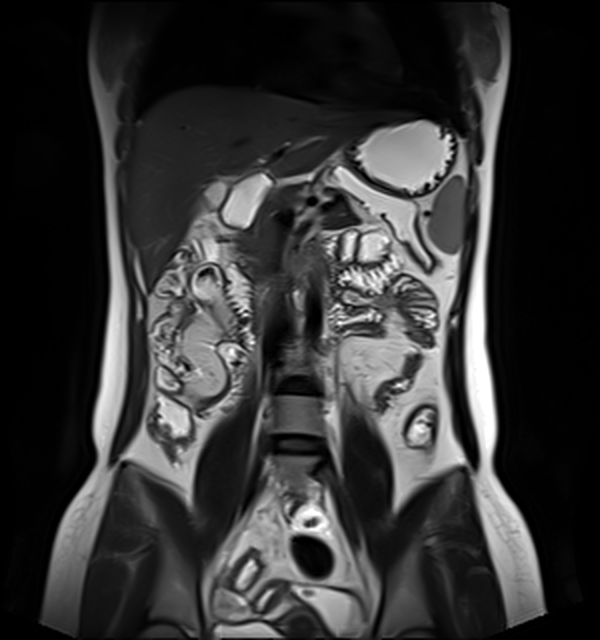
Coronal T2-weighted MRI of the abdomen and pelvis (MR enterography).
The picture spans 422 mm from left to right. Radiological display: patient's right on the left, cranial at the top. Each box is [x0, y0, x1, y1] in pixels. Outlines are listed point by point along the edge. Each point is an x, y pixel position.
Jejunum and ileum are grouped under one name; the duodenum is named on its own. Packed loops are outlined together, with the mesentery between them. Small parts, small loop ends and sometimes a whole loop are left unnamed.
The slice passes through the stomach to the left of the midline, the duodenum on both sides of the midline, the small intestine on both sides of the midline, the appendix to the right of the midline, the ascending colon to the right of the midline, the transverse colon on both sides of the midline, the descending colon to the left of the midline and the sigmoid colon.
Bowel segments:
- Stomach: box [344, 118, 457, 197]
- Duodenum: box [218, 172, 275, 231]; outline 230,262 245,264 247,275 258,282 266,276 273,278 280,268 287,270 289,274 287,281 277,282 275,289 267,296 263,309 254,309 251,319 247,321 236,317 224,297 224,268; outline 346,230 357,230 351,259 340,259 335,271 331,265 316,267 308,263 303,273 292,273 290,266 296,259 292,254 310,238 325,238
- Small intestine: outline 204,262 221,266 223,299 240,326 253,326 255,345 249,352 245,375 239,376 231,409 217,419 194,417 193,441 178,445 168,441 168,434 158,423 154,407 158,388 154,383 154,362 148,340 152,322 174,296 190,285 196,266, minus the area inside outline 206,308 209,308 213,321 225,332 213,344 213,351 225,370 227,385 192,411 188,402 176,392 184,391 186,382 200,371 200,364 182,347 182,338; outline 248,546 257,548 261,558 261,569 253,581 239,592 245,596 250,606 252,600 260,595 264,582 285,580 289,583 277,605 269,611 258,613 257,619 252,619 245,625 218,621 210,615 212,594 216,593 216,588 227,588 236,593 230,578 236,558; box [282, 496, 329, 531]; outline 370,228 387,232 393,249 403,260 401,269 431,288 439,304 435,345 431,349 419,350 423,354 423,365 415,374 413,385 405,393 396,395 383,413 372,409 374,392 382,382 402,373 406,354 416,347 406,335 404,318 396,311 391,299 380,297 369,303 385,314 383,337 334,337 328,319 338,295 334,283 338,264 340,260 354,257 358,232
- Appendix: outline 154,440 156,442 161,442 162,440 164,442 171,442 179,452 179,461 181,462 181,465 179,467 174,467 168,457 168,450 165,447 160,449 154,443
- Ascending colon: outline 148,410 157,414 157,423 167,434 167,441 156,441 146,435 144,414; outline 158,278 167,280 181,291 169,301 154,295 152,284
- Transverse colon: outline 190,238 217,238 221,251 217,261 196,265 187,287 180,289 160,276 168,267 172,254; outline 328,164 345,166 362,184 372,190 415,200 419,206 419,219 410,213 392,231 379,215 370,213 349,191 328,183 322,177 322,170
- Descending colon: outline 410,214 417,218 419,233 427,249 437,258 437,267 431,273 424,273 394,235 402,225 402,220; box [400, 400, 437, 455]
- Sigmoid colon: box [288, 534, 335, 579]; box [290, 582, 367, 635]